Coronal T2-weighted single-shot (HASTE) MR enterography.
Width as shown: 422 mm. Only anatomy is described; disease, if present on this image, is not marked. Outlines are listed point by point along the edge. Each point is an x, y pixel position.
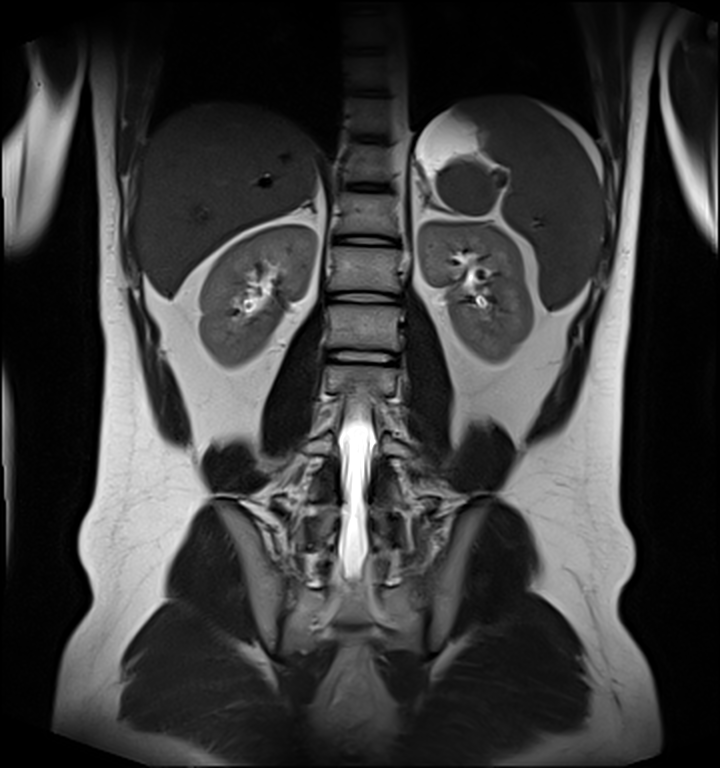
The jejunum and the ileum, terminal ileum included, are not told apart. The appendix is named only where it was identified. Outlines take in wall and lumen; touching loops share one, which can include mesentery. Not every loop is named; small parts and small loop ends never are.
{"stomach": "outline 446,106 447,115 452,120 475,124 481,130 481,147 471,155 460,155 448,161 445,169 438,171 435,177 428,177 424,168 416,163 412,142 424,124", "rectum": "outline 354,664 359,664 367,676 369,703 365,723 348,729 342,725 338,708 330,705 330,692 336,676"}